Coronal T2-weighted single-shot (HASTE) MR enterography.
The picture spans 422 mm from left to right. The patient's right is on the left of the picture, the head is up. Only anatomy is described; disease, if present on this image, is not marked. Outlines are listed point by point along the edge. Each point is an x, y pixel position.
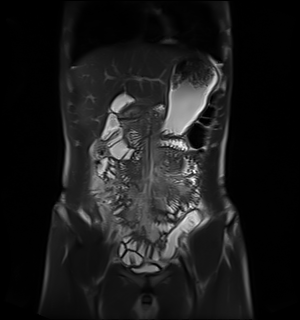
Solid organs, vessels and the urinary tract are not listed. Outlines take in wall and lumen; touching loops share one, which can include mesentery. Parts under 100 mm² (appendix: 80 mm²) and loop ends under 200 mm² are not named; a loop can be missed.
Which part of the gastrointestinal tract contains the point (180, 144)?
Small intestine (jejunum and ileum).
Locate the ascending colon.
Outline 99,137 104,141 106,154 100,159 100,163 98,166 96,166 94,163 95,157 93,154 93,151.
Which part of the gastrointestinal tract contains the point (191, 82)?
Stomach.
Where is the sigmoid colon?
Outline 195,208 201,211 202,219 191,231 179,238 179,244 174,256 167,261 162,261 159,253 165,244 167,235 178,224 187,212.
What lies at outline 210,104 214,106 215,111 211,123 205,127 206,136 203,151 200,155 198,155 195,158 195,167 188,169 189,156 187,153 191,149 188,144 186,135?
Transverse colon.
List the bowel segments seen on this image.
This slice shows the stomach on the left side, the duodenum, the small intestine (jejunum and ileum) on both sides, the ascending colon on the right side, the transverse colon on both sides and the sigmoid colon on the left side.